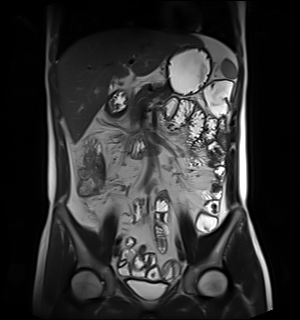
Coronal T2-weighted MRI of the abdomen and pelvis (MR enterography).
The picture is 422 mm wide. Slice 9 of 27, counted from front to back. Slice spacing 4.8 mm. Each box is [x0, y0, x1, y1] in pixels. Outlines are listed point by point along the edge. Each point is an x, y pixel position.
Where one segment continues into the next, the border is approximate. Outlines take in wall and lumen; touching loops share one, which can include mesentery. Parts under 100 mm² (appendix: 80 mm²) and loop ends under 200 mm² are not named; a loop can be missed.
The stomach lies in 2 separate regions: box [105, 89, 127, 119]; box [166, 46, 212, 96].
The duodenum lies at box [119, 136, 148, 159].
Jejunum/ileum, 4 separate parts: box [117, 237, 159, 280]; box [129, 199, 142, 223]; box [154, 190, 169, 234]; outline 172,96 193,99 208,115 215,118 220,118 223,116 226,118 226,172 222,182 222,196 220,200 220,208 217,214 211,213 203,208 205,200 201,196 201,192 203,190 208,192 210,190 211,184 215,179 213,169 206,164 200,166 189,165 188,159 190,156 190,148 186,143 187,128 185,126 174,128 170,125 168,121 161,119 161,116 167,107 166,101, not counting the area inside outline 203,149 205,150 205,155 199,156 197,154 197,153.
The cecum occupies box [77, 178, 104, 197].
The ascending colon lies at box [77, 137, 105, 181].
The transverse colon occupies outline 215,79 228,79 234,82 231,97 228,103 229,109 225,115 220,117 215,117 208,114 195,99 201,92 203,87.
The sigmoid colon appears in 3 parts: box [154, 224, 167, 253]; box [159, 259, 181, 281]; box [195, 209, 218, 233].